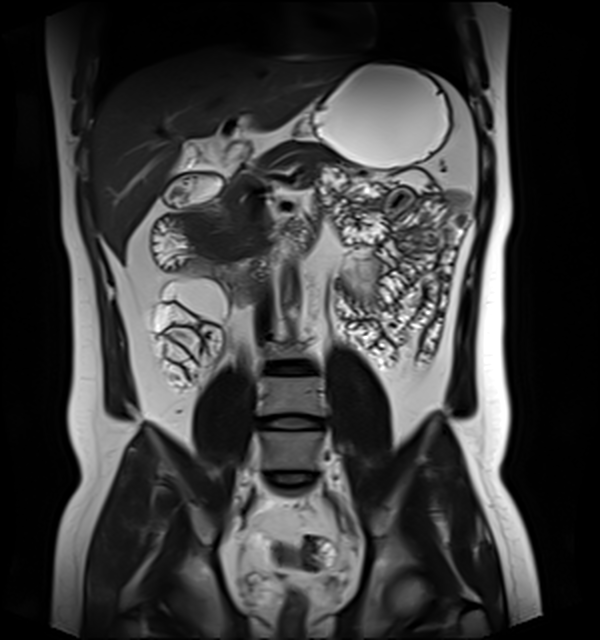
MR enterography, coronal T2-weighted HASTE.
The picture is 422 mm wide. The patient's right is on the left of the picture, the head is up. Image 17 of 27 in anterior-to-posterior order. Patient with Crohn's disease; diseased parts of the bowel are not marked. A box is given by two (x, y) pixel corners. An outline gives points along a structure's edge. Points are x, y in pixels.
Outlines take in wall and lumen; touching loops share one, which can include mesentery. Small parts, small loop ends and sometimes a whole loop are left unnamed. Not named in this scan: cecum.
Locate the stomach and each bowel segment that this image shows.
This slice shows the stomach, the duodenum, the small bowel on both sides of the midline, the ascending colon on the patient's right, the transverse colon on the patient's left, the descending colon on the patient's left, the sigmoid colon and the rectum.
The stomach occupies box (310, 62)-(453, 171).
Duodenum: outline (188, 170) (215, 170) (227, 180) (223, 193) (213, 201) (177, 212) (185, 222) (185, 231) (198, 258) (245, 270) (254, 258) (275, 254) (270, 247) (272, 240) (282, 231) (290, 216) (302, 213) (302, 204) (312, 193) (310, 184) (319, 176) (317, 197) (327, 208) (327, 213) (321, 218) (315, 245) (297, 261) (274, 269) (267, 281) (256, 283) (245, 305) (232, 305) (230, 294) (213, 275) (164, 273) (150, 259) (148, 232) (160, 216) (174, 211) (162, 201) (166, 184) (176, 174).
The small bowel lies in 2 separate regions: box (148, 302)-(227, 389); box (318, 166)-(447, 369).
The ascending colon is seen at outline (176, 276) (213, 276) (231, 300) (229, 321) (221, 329) (216, 329) (173, 301) (162, 303) (158, 299) (158, 290) (166, 280).
The transverse colon occupies outline (410, 166) (427, 168) (435, 176) (435, 183) (441, 186) (443, 191) (441, 193) (414, 193) (405, 185) (398, 185) (395, 181) (393, 183) (386, 181) (392, 172).
The descending colon occupies outline (448, 190) (461, 190) (471, 196) (473, 219) (459, 246) (453, 266) (443, 333) (437, 353) (429, 367) (420, 371) (414, 365) (418, 338) (422, 328) (434, 317) (442, 297) (438, 260) (444, 247) (442, 224) (448, 211) (444, 194).
The sigmoid colon occupies box (270, 534)-(337, 573).
The rectum is seen at box (278, 588)-(307, 635).